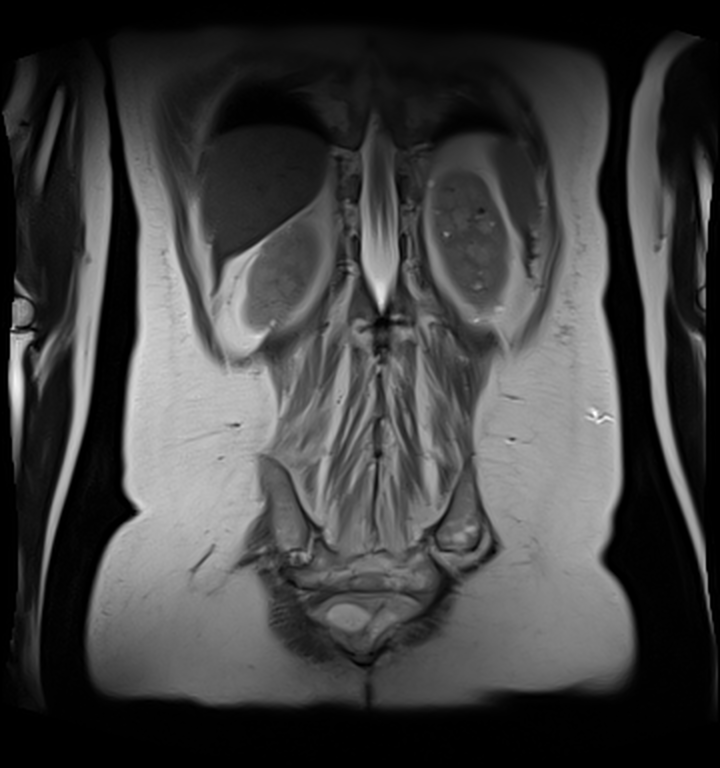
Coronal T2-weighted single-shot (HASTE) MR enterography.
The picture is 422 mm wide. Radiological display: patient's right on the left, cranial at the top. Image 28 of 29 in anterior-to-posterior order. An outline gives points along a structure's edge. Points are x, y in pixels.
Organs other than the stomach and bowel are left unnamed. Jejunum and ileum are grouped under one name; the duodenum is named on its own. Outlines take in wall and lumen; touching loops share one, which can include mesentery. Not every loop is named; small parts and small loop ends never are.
This slice shows the rectum.
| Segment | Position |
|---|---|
| rectum | outline 344,600 357,602 371,610 373,617 363,631 344,633 324,619 328,606 |